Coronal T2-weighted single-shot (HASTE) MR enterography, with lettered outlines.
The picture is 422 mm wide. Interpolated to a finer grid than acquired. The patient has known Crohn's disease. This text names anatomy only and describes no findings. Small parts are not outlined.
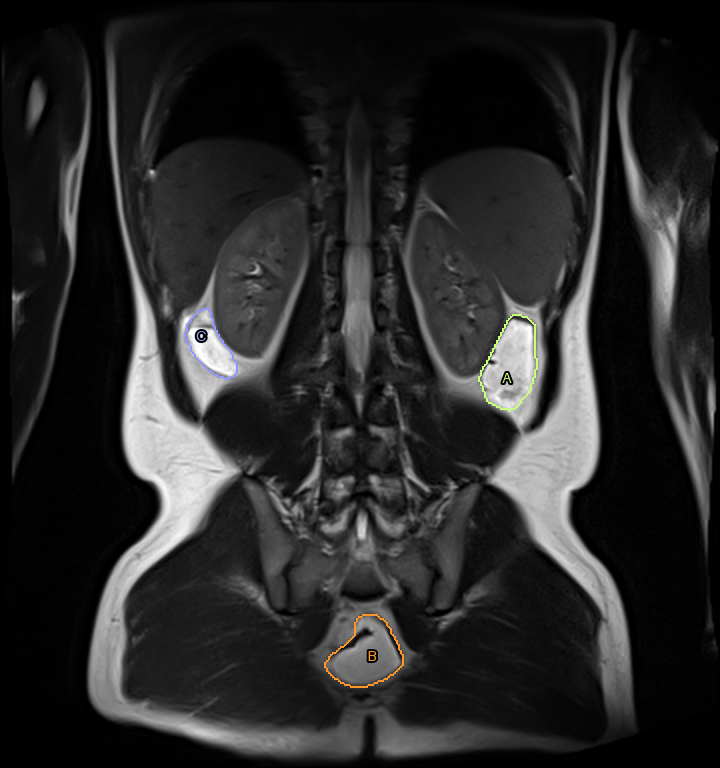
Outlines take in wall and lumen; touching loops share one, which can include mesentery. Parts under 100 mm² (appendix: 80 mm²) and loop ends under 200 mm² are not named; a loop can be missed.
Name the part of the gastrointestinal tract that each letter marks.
A: descending colon
B: rectum
C: ascending colon